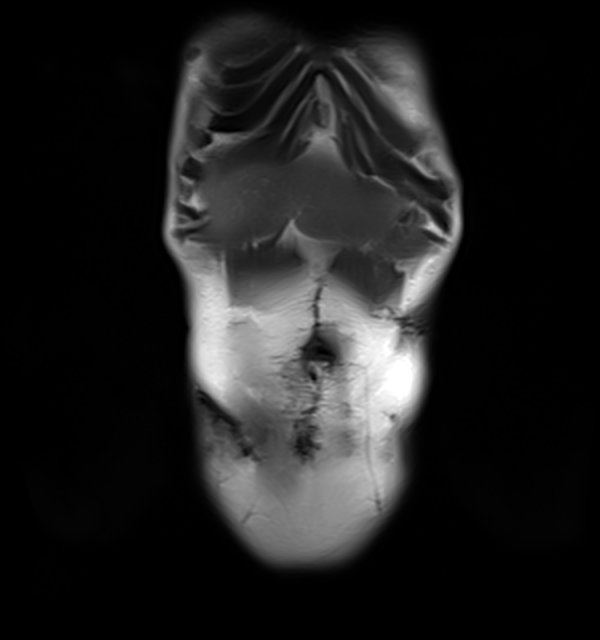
Magnetic resonance enterography at 3 T, coronal T2 HASTE.
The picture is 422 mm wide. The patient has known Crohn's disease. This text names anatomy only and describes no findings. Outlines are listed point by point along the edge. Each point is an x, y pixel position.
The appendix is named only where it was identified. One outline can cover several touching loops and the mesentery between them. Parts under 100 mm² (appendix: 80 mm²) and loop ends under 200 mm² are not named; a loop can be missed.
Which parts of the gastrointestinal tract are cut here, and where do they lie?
The slice passes through the stomach to the left of the midline.
The stomach lies at outline (410, 208) (417, 212) (417, 219) (405, 235) (398, 235) (390, 243) (386, 234) (396, 223) (396, 216).